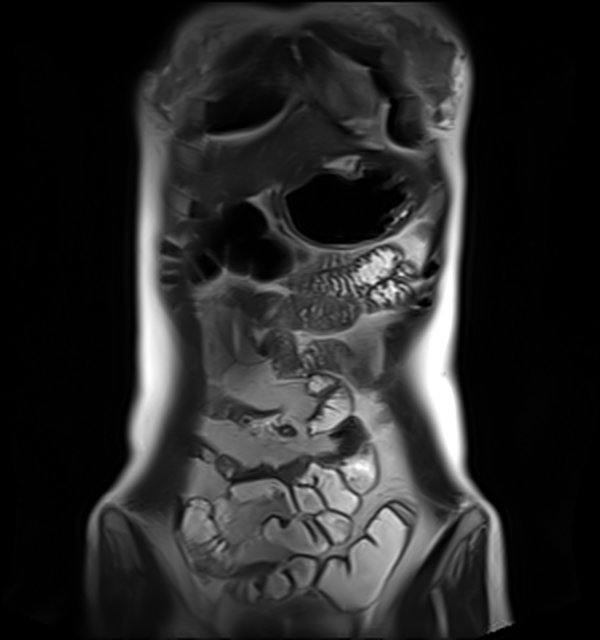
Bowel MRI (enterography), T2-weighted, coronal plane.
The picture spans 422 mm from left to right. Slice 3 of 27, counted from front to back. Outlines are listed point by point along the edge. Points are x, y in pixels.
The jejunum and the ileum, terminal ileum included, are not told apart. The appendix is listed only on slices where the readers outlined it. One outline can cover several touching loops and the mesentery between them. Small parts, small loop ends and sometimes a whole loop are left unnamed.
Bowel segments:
- Stomach: outline 370,154 395,156 411,162 417,166 425,182 425,195 419,207 393,235 382,237 371,245 348,245 338,249 333,245 312,245 290,229 284,211 284,182 290,174 310,168 349,170
- Jejunum/ileum: outline 382,244 399,246 419,270 417,279 411,282 409,299 395,307 371,313 362,311 347,329 341,331 295,332 302,342 326,338 341,340 371,364 377,383 369,389 358,389 339,373 333,375 349,388 353,396 351,413 363,422 369,441 377,450 379,481 363,496 361,507 353,516 353,531 349,539 332,545 319,558 319,569 311,587 296,591 281,601 260,601 253,605 236,601 226,591 228,580 225,577 196,571 186,561 180,547 176,518 184,502 192,496 215,500 225,496 228,489 228,482 216,471 214,464 196,457 194,448 205,442 218,454 235,458 244,468 255,468 260,464 277,468 304,454 319,456 336,449 327,433 308,435 306,431 306,420 320,401 306,391 306,378 278,377 272,369 272,360 258,351 276,313 276,308 264,296 279,294 287,298 297,294 320,269 322,256 337,254 353,258, not counting the area inside outline 254,500 267,500 273,504 273,513 259,524 259,537 289,555 283,561 258,559 234,565 230,559 230,542 222,537 218,520 227,522 232,517 232,506; outline 220,398 231,398 258,410 279,410 281,421 291,424 297,433 293,437 284,437 273,431 252,433 229,419 216,419 208,410
- Transverse colon: outline 240,200 253,202 265,214 269,231 290,248 303,250 305,259 296,261 289,273 269,283 232,273 227,267 222,267 215,279 201,283 192,281 188,277 188,260 196,226 224,204
- Sigmoid colon: outline 390,500 395,500 408,512 415,512 413,533 405,553 371,605 359,611 340,611 316,589 316,574 328,556 345,556 350,544 364,533 364,526 372,514